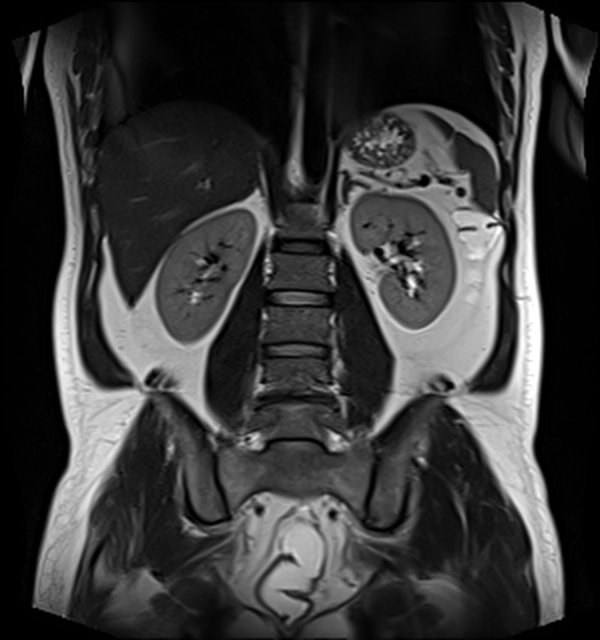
MR enterography, coronal T2-weighted HASTE.
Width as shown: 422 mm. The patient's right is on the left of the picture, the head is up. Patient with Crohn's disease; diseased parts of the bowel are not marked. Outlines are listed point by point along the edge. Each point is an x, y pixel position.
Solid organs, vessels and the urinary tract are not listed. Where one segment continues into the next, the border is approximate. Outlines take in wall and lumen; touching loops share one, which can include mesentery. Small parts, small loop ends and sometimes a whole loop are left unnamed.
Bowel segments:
- Stomach: outline 376,114 395,114 413,130 415,149 403,163 393,167 372,167 352,157 348,138
- Descending colon: outline 458,206 473,206 489,212 503,226 495,247 483,261 468,261 464,255 464,246 458,241 450,215
- Rectum: outline 286,514 307,518 308,522 317,524 327,542 325,575 311,594 313,611 289,627 264,609 254,597 256,580 280,553 274,530 276,522